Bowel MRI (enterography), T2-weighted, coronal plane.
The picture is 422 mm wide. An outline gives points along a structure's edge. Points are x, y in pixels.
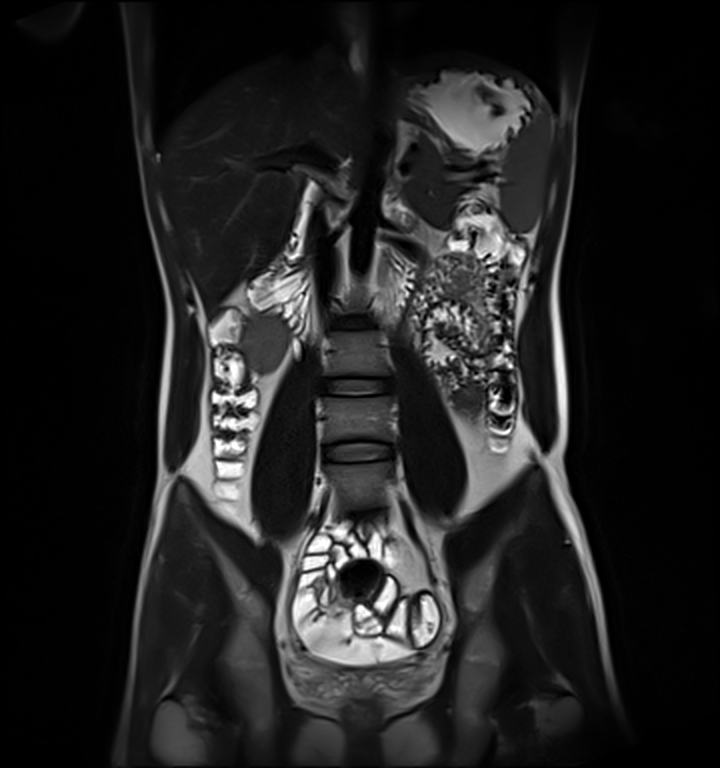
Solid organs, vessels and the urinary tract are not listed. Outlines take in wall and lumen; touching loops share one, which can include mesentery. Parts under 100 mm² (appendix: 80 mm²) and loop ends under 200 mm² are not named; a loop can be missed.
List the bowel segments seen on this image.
Seen on this image: the stomach to the left of the midline, the duodenum to the right of the midline, the small intestine on both sides of the midline, the ascending colon to the right of the midline, the transverse colon to the left of the midline, the descending colon to the left of the midline, the sigmoid colon and the rectum.
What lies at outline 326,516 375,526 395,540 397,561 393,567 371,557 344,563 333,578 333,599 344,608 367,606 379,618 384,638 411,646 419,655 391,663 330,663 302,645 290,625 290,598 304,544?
Small intestine.
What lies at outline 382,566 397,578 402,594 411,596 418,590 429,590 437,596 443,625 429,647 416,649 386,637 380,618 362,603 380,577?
Sigmoid colon.
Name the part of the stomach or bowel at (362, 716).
Rectum.
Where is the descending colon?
Outline 496,222 503,224 510,234 527,246 527,261 515,294 513,319 510,319 504,298 496,291 494,278 482,269 472,253 474,234 489,232; outline 514,332 519,415 511,432 509,449 505,453 494,453 488,447 490,432 486,427 486,368 502,342.